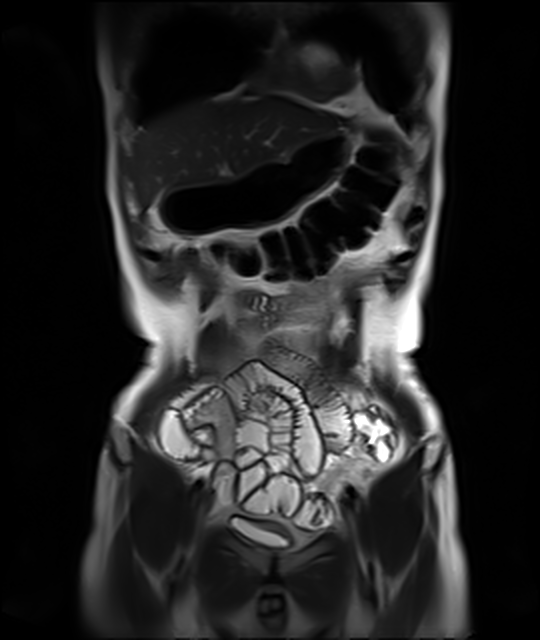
Bowel MRI (enterography), T2-weighted, coronal plane.
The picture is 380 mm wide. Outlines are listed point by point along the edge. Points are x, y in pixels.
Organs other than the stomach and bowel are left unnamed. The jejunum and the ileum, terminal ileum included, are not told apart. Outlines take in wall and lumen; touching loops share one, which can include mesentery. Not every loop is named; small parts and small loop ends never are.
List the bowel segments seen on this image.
This slice shows the stomach on both sides of the midline, the small intestine on both sides of the midline, the transverse colon on both sides of the midline and the sigmoid colon.
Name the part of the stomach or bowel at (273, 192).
Stomach.
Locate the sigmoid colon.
Outline 310,484 331,500 335,521 325,529 302,531 290,518 300,507 304,492; outline 374,404 381,406 381,415 393,422 397,432 397,447 387,463 346,457 346,450 358,433 354,414.
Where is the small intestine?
Outline 242,290 261,290 272,296 317,290 317,299 291,312 295,316 313,310 315,317 309,323 282,323 275,331 303,330 319,334 337,352 349,373 359,378 367,399 373,404 353,414 357,433 345,455 335,467 322,471 305,488 299,507 291,517 252,517 233,503 222,505 207,481 190,479 186,470 168,457 156,441 156,426 162,410 194,378 221,380 246,360 260,355 260,344 272,332 260,331 254,314 240,305 238,294, excluding the area inside outline 224,408 229,408 235,420 231,434 231,457 220,457 216,449 218,430 213,421 206,419 210,414.
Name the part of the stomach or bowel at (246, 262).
Transverse colon.